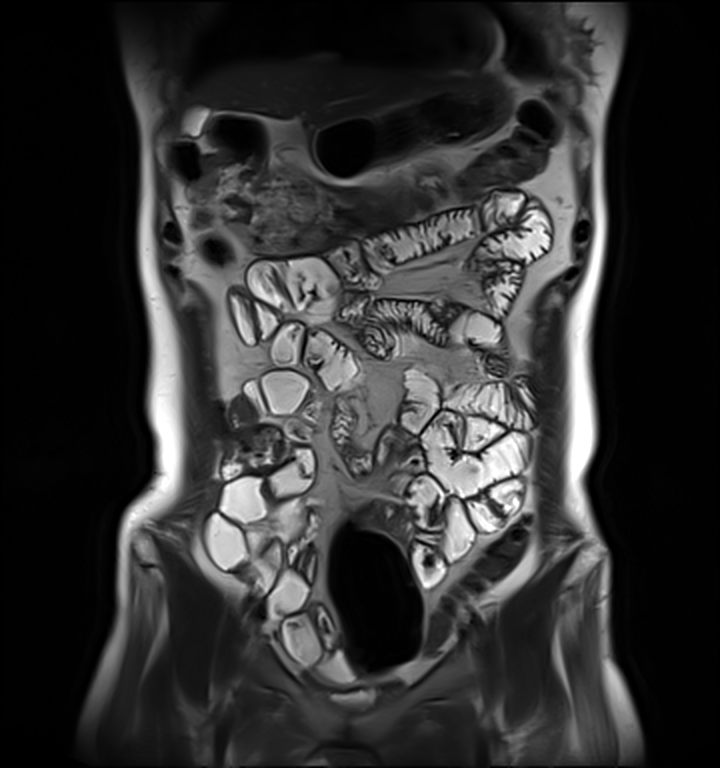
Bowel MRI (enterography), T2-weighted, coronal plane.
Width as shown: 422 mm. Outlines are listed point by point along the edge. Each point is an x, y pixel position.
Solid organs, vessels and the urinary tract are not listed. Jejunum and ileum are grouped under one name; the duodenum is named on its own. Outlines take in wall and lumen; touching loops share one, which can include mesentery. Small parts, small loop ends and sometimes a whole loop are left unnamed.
This slice shows the stomach on both sides, the small bowel on both sides, the ascending colon on the right side, the transverse colon on both sides and the sigmoid colon.
The stomach occupies outline 486,76 505,86 511,111 505,123 481,141 428,149 353,179 336,179 320,171 308,153 310,134 338,118 366,108 413,100 452,78.
The small bowel lies in 2 separate regions: outline 274,370 295,370 307,376 311,399 321,404 317,427 309,440 317,456 317,473 313,487 305,494 319,514 313,540 317,571 309,603 323,604 335,622 339,645 353,672 353,679 347,683 334,683 313,667 292,661 278,641 278,620 268,615 262,596 239,577 220,571 202,545 202,522 216,507 220,493 218,464 232,441 228,404 240,391 242,382, minus the area inside outline 264,416 267,416 268,418 283,418 284,416 295,417 291,421 280,425 279,423 272,423 271,421 264,421; outline 506,184 539,198 553,220 553,245 527,266 523,287 503,320 513,362 511,373 527,376 535,400 531,453 523,470 525,497 521,509 499,531 477,536 469,553 449,566 439,585 422,589 406,546 364,515 364,506 372,500 398,501 388,491 392,466 378,467 363,479 354,479 348,473 328,433 338,396 326,391 316,376 301,365 274,367 265,343 244,345 230,321 226,294 232,286 244,283 244,270 260,256 285,258 329,246 346,236 375,236 406,220 423,218 426,212 422,210 430,206 434,212 463,206 458,194 475,198, minus the area inside outline 472,238 477,238 477,241 465,265 479,278 483,296 481,309 441,297 406,299 376,295 384,274 390,268 437,254 and outline 302,316 309,316 318,324 335,320 351,328 361,349 384,362 403,356 420,338 438,348 465,346 479,356 487,381 440,383 421,367 408,365 401,374 403,395 397,404 395,421 381,428 371,449 362,449 352,437 358,414 344,397 360,379 360,358 331,331 308,323.
The ascending colon occupies outline 210,230 223,234 235,250 235,259 223,267 206,263 198,253 198,236.
Transverse colon: outline 530,98 547,104 559,124 559,137 549,150 547,163 533,177 494,187 475,197 458,193 457,197 438,201 375,235 346,235 329,245 297,253 254,249 236,237 214,211 213,195 203,203 186,197 184,188 188,182 178,177 170,161 172,148 180,144 195,142 202,154 213,152 204,139 206,124 214,116 231,114 265,124 272,168 289,164 324,186 377,188 400,178 413,178 422,168 459,178 464,168 512,135 518,125 518,108.
The sigmoid colon appears in 2 parts: outline 344,520 355,520 362,528 391,538 409,562 423,596 423,643 417,657 377,677 360,677 354,671 344,649 340,618 326,589 328,544 336,526; outline 522,514 533,516 529,545 523,559 495,587 479,597 468,597 459,602 447,639 435,657 428,657 426,642 430,635 430,616 438,607 440,598 472,567 484,548 497,540.